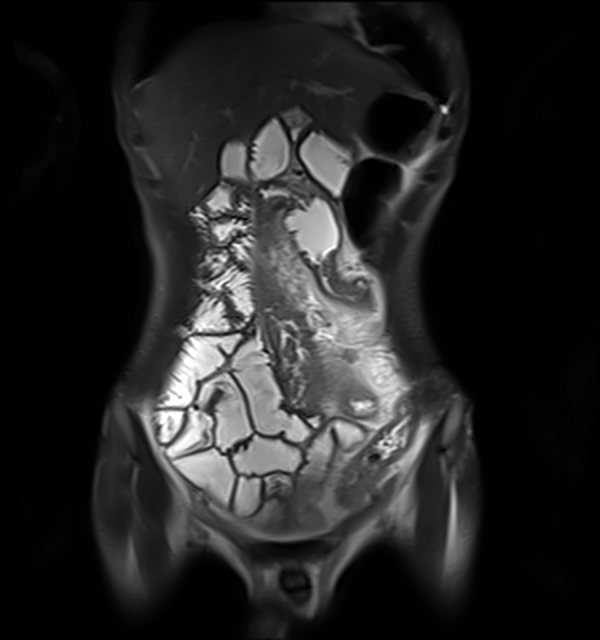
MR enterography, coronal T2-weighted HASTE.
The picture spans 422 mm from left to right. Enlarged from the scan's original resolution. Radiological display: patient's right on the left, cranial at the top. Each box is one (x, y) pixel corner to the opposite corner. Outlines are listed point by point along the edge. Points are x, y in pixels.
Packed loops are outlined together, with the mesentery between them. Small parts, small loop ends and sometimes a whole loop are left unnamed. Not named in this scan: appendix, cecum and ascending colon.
The slice passes through the stomach on both sides of the midline, the small intestine on both sides of the midline, the transverse colon and the sigmoid colon to the left of the midline.
Bowel segments:
- Stomach: outline 292,102 303,104 320,128 353,142 357,155 347,158 349,167 339,186 337,199 308,179 296,159 293,145 289,146 283,169 275,175 251,183 244,177 250,130 264,114 271,114; box (356, 94) to (437, 163)
- Small intestine: outline 218,180 232,184 247,182 255,186 257,207 261,212 255,222 255,239 265,254 259,274 259,301 273,330 281,369 289,384 291,407 300,414 333,410 330,416 351,420 351,415 336,409 346,397 346,386 361,386 379,402 377,429 368,431 364,427 361,439 353,447 340,447 335,452 331,469 317,489 296,487 273,515 258,513 253,517 236,517 212,503 201,489 188,483 168,463 152,429 156,396 166,385 180,345 182,326 196,303 192,273 196,236 186,221 186,212
- Transverse colon: outline 290,146 291,163 289,164 287,171 279,179 282,182 285,182 298,194 303,194 304,196 315,194 316,196 325,198 333,206 334,210 338,205 338,192 340,191 340,186 342,185 342,182 348,173 348,168 350,167 348,158 363,156 364,154 391,156 392,158 397,158 403,164 403,167 407,172 407,183 405,184 405,187 393,199 389,200 389,203 383,210 383,215 379,222 379,229 377,230 377,237 375,238 373,247 369,251 358,255 352,249 352,246 344,233 341,249 337,252 337,275 340,278 343,278 348,284 351,284 352,278 356,274 361,274 371,284 371,291 375,296 373,303 364,305 363,307 354,307 349,303 342,303 327,291 324,291 316,283 312,270 296,253 296,250 292,247 292,242 290,241 290,234 282,225 282,216 284,215 283,209 275,216 275,233 273,234 273,239 265,246 265,249 267,250 267,269 275,274 275,277 281,286 281,295 284,298 287,298 296,308 303,308 306,296 311,294 319,302 321,313 325,316 325,319 329,320 335,328 335,337 321,348 319,357 317,358 319,360 319,367 321,368 323,375 327,378 329,385 332,388 345,388 345,397 343,398 343,401 331,411 310,411 309,413 300,413 292,407 292,404 290,403 290,384 288,383 288,378 286,377 284,370 282,369 282,360 278,355 274,330 264,315 262,302 260,301 260,274 262,273 262,266 264,265 266,254 256,239 256,222 262,212 258,207 256,186 252,182 267,180 268,178 275,176 278,172 281,172 288,161
- Sigmoid colon: outline 404,400 411,402 415,416 411,445 373,482 359,505 342,505 340,488 350,464 380,434 398,421 398,406